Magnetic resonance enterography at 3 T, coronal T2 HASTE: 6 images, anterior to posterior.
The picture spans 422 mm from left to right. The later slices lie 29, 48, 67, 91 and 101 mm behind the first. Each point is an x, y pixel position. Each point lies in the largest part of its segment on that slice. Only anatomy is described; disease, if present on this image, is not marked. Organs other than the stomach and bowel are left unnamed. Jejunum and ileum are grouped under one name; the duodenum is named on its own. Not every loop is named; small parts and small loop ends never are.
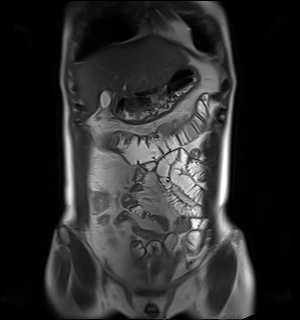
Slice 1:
Stomach (134, 106), small bowel (195, 223), transverse colon (134, 149), sigmoid colon (193, 241).
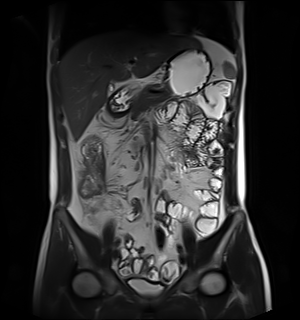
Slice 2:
Stomach (187, 73), duodenum (137, 145), small bowel (217, 183), cecum (87, 188), ascending colon (92, 149), transverse colon (212, 101), sigmoid colon (205, 226).
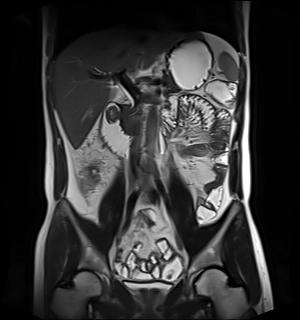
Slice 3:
Stomach (189, 63), duodenum (114, 137), small bowel (224, 158), cecum (86, 184), ascending colon (92, 170), transverse colon (223, 93), sigmoid colon (173, 268).
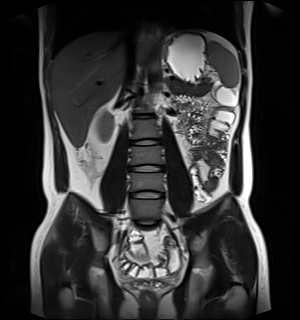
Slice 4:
Stomach (186, 56), small bowel (183, 99), descending colon (223, 116), sigmoid colon (136, 247), rectum (148, 299).
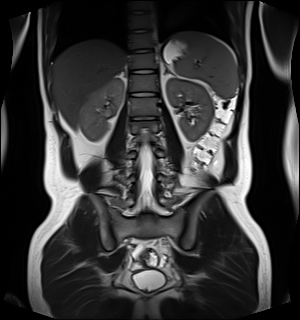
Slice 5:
Stomach (175, 49), small bowel (164, 259), descending colon (203, 152), sigmoid colon (149, 257), rectum (147, 280).
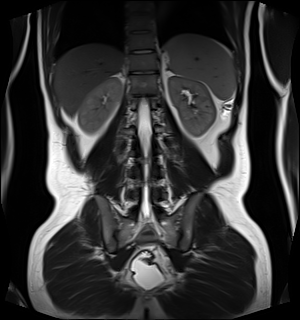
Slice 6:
Descending colon (226, 108), sigmoid colon (147, 254), rectum (146, 274).
In order along the tract: stomach (slices 1, 2, 3, 4 and 5); duodenum (slices 2 and 3); small bowel (slices 1, 2, 3, 4 and 5); cecum (slices 2 and 3); ascending colon (slices 2 and 3); transverse colon (slices 1, 2 and 3); descending colon (slices 4, 5 and 6); sigmoid colon (slices 1, 2, 3, 4, 5 and 6); rectum (slices 4, 5 and 6).